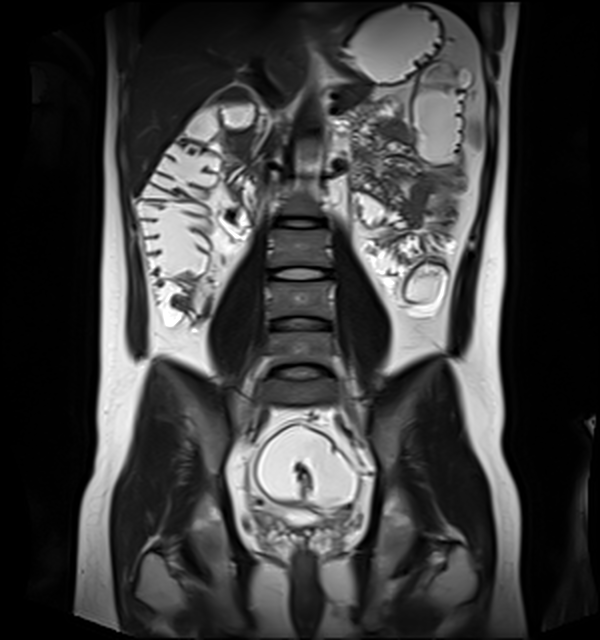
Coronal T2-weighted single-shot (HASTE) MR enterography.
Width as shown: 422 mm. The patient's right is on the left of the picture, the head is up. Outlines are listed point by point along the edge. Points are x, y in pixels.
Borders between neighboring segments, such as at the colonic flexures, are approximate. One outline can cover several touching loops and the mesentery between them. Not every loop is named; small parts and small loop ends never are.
Seen on this image: the stomach to the left of the midline, the duodenum on both sides of the midline, the small intestine (jejunum and ileum) on both sides of the midline, the appendix to the right of the midline, the cecum to the right of the midline, the ascending colon to the right of the midline, the transverse colon on both sides of the midline, the descending colon to the left of the midline, the sigmoid colon and the rectum.
{"stomach": "outline 392,2 421,2 429,6 443,22 445,41 433,61 405,83 390,87 374,85 342,69 336,61 336,46 364,16", "duodenum": "outline 238,100 253,100 259,108 255,127 247,131 232,131 222,127 216,115 220,104; outline 248,166 259,182 259,207 255,212 255,225 244,206 232,201 228,191 228,186 236,176; outline 370,102 375,105 357,129 352,129 345,135 336,131 336,118 347,114 354,104", "small intestine (jejunum and ileum)": "outline 228,206 241,206 253,220 253,231 239,253 220,255 214,247 214,232 218,225 216,212; outline 384,96 395,96 403,104 403,117 413,134 413,151 422,164 436,172 461,170 465,176 465,189 455,196 455,209 459,215 451,224 457,242 453,253 443,259 424,257 395,280 389,295 378,274 370,267 362,244 364,240 377,238 390,230 387,227 364,227 352,215 348,201 350,132 364,123 376,105 374,102, excluding the area inside outline 378,158 381,158 383,160 383,165 387,169 385,171 382,171 376,177 374,175 374,172 378,169 376,167 376,164 378,163 and outline 410,178 415,178 417,181 415,183 412,183 407,188 407,191 409,192 409,197 406,199 404,197 404,194 402,193 402,188 400,187 400,184 402,182 405,182 406,180 409,180", "appendix": "outline 208,296 213,298 211,307 209,308 209,315 201,322 197,331 192,333 190,331 192,322 188,319 187,315 182,313 182,308 186,304 191,304 193,306 193,313 197,318 202,313 204,302 208,299", "cecum": "outline 156,280 183,280 195,290 193,305 186,303 181,308 181,313 187,319 175,327 166,327 160,319 152,293", "ascending colon": "outline 178,134 196,142 215,138 223,158 219,183 207,200 213,222 213,251 209,269 199,279 154,281 148,273 136,202 158,158", "transverse colon": "outline 204,108 215,108 219,122 217,137 196,141 182,135 184,126 194,114; outline 434,60 449,62 454,68 467,68 473,76 469,87 465,91 457,87 418,87 418,74", "descending colon": "outline 424,258 443,260 449,268 449,281 439,311 429,319 414,319 402,307 400,290 404,276; outline 414,84 428,90 457,88 465,92 461,169 436,171 418,159 410,125 410,96", "sigmoid colon": "outline 290,424 303,424 327,434 337,449 347,456 359,478 357,497 351,503 329,511 318,509 306,501 306,476 295,467 256,467 256,456 264,442", "rectum": "outline 254,468 295,468 303,482 305,499 293,505 268,499 254,481"}